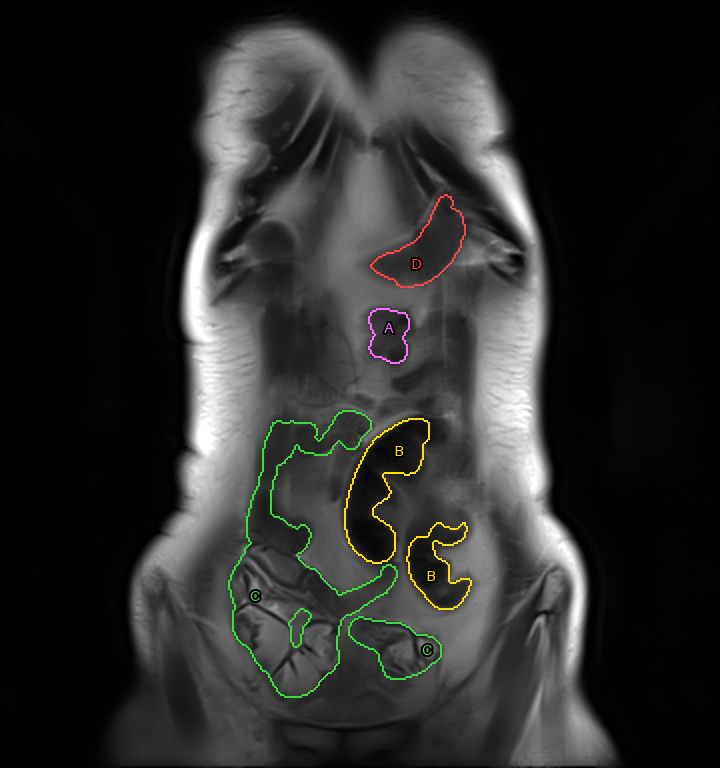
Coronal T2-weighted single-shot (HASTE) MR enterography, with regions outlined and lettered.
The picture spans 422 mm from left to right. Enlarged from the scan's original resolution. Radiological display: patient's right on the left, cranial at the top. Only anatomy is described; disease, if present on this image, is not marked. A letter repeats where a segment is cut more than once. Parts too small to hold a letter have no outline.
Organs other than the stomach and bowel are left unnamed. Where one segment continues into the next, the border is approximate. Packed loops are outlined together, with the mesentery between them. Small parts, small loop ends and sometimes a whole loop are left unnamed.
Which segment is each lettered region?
A: transverse colon
B: sigmoid colon
C: small intestine (jejunum and ileum)
D: stomach